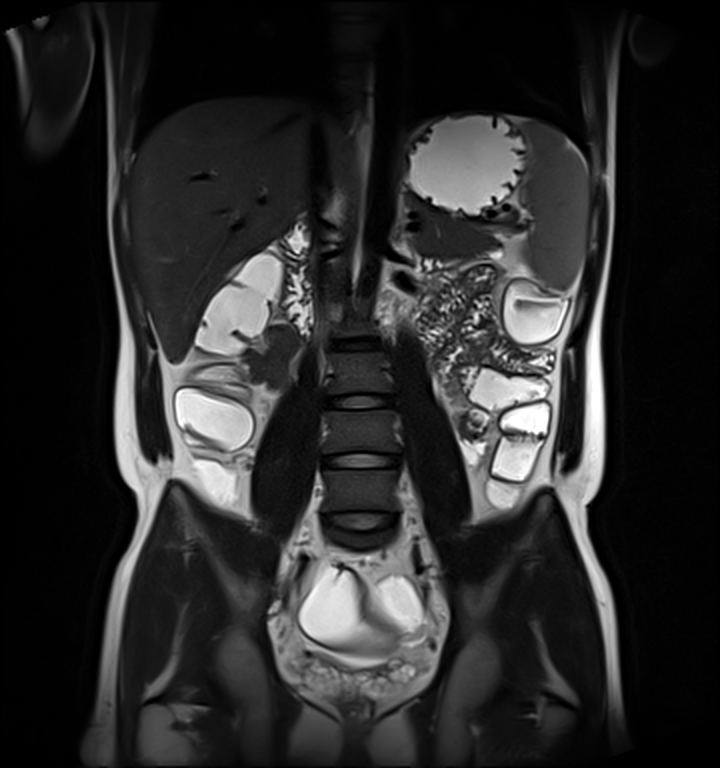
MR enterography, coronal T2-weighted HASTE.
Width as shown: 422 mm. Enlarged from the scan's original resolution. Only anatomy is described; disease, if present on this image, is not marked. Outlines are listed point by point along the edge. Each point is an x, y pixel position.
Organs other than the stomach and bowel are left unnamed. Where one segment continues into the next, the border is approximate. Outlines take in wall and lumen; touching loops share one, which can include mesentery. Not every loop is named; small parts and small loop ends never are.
Seen on this image: the stomach on the left side, the duodenum on the right side, the small intestine on both sides, the cecum on the right side, the ascending colon on the right side, the descending colon on the left side, the sigmoid colon on both sides and the rectum.
{"stomach": "outline 458,112 505,116 521,130 529,146 529,163 517,189 507,201 479,217 440,211 420,201 402,183 410,144 430,122", "duodenum": "outline 298,220 307,224 311,238 305,267 313,286 317,323 309,339 302,339 289,323 276,315 284,269 280,236", "small intestine": "outline 268,328 291,328 301,336 301,347 287,368 289,389 268,389 265,383 250,383 250,366 242,361 248,350 265,352 270,347 266,343; outline 420,256 497,264 503,273 493,292 493,307 501,331 520,348 539,346 555,352 549,395 510,405 496,413 487,432 487,451 477,465 468,465 458,447 458,418 468,409 468,402 461,393 446,393 436,383 430,358 414,327 412,312 422,293 416,271", "cecum": "outline 200,450 221,450 235,458 239,476 235,503 220,505 204,489 202,480 190,465 192,456", "ascending colon": "outline 266,248 281,262 279,291 265,331 239,358 241,379 251,394 249,405 255,414 255,433 235,453 200,449 190,457 190,448 174,421 172,394 184,383 190,368 206,361 192,347 196,326 210,296 222,282 244,260", "descending colon": "outline 540,400 551,404 551,429 545,445 531,477 521,486 515,505 511,509 496,509 486,499 484,484 500,437 498,414 510,406; outline 524,270 529,270 544,286 569,296 571,300 559,335 533,347 516,345 504,333 500,323 502,292 506,284", "sigmoid colon": "outline 326,562 341,562 353,568 367,586 353,594 335,636 341,651 326,649 304,637 294,617 316,570; outline 386,574 403,574 415,584 423,604 423,625 419,631 402,633 382,607 372,588", "rectum": "outline 362,588 371,590 381,617 399,630 399,641 389,651 346,653 336,643 352,598; outline 342,696 369,698 373,702 373,715 365,723 348,721 338,707"}